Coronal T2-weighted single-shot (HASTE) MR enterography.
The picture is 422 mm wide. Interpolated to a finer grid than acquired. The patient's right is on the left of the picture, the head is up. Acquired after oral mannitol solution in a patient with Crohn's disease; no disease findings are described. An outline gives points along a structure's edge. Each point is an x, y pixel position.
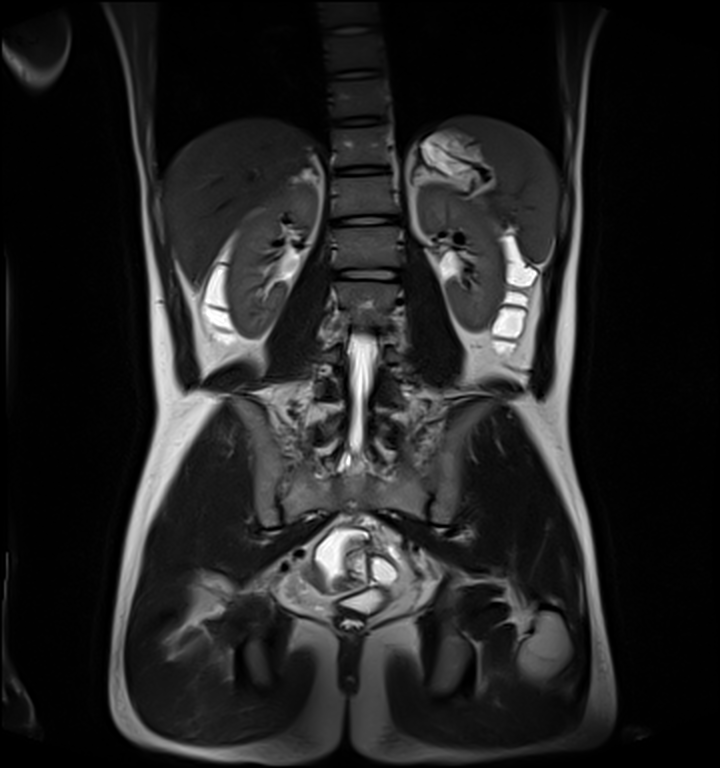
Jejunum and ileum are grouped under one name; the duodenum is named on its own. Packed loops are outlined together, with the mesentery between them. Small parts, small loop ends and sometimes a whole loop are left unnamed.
Seen on this image: the stomach on the left side, the small intestine, the ascending colon on the right side, the descending colon on the left side, the sigmoid colon and the rectum.
Stomach: outline 446,124 453,124 471,134 481,146 487,167 479,170 479,177 473,183 454,183 428,167 418,151 418,144 426,134.
The small intestine lies at outline 388,546 399,552 403,570 395,581 389,585 372,585 362,583 352,575 348,565 350,554 360,548 371,548 379,554.
The ascending colon is seen at outline 218,260 227,262 225,293 235,328 235,341 229,345 210,337 198,313 200,294.
The descending colon lies at outline 504,232 515,236 519,253 528,264 537,268 539,275 533,287 525,292 529,296 529,309 523,335 511,353 500,355 492,347 490,326 508,289 504,277 506,256 500,241.
The sigmoid colon lies at outline 336,526 365,528 371,536 371,547 360,547 346,557 343,543 322,539.
Rectum, 2 separate parts: outline 320,540 343,544 345,552 347,581 333,593 320,591 314,583 312,550; outline 366,586 385,588 391,596 389,603 372,615 363,629 355,633 340,631 332,623 334,602.